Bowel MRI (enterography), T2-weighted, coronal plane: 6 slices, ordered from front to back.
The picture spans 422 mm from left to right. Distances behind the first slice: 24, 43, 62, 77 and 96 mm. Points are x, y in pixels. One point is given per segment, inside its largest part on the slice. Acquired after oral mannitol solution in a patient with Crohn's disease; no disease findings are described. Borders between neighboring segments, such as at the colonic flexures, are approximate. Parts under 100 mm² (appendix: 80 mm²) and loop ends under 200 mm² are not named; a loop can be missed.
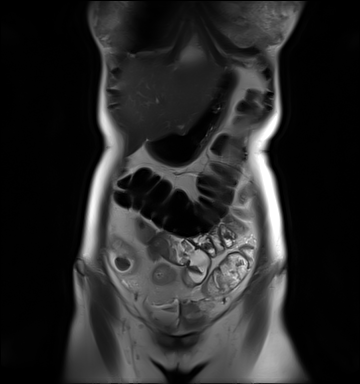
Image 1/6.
Stomach (175, 149), small intestine (228, 242), cecum (117, 253), transverse colon (144, 191), sigmoid colon (233, 269).
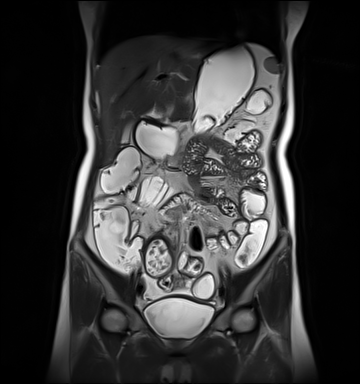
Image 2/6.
Stomach (226, 77), small intestine (261, 199), cecum (124, 260), ascending colon (110, 217), transverse colon (123, 177), descending colon (261, 226), sigmoid colon (251, 246).
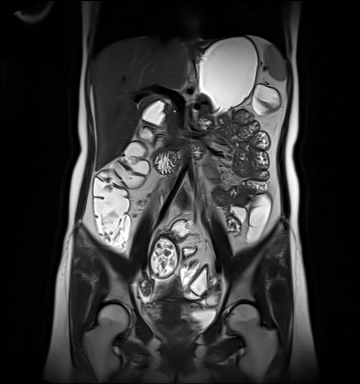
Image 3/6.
Stomach (226, 70), duodenum (166, 162), small intestine (242, 217), cecum (120, 242), ascending colon (111, 203), transverse colon (259, 104), descending colon (260, 211), sigmoid colon (200, 285).
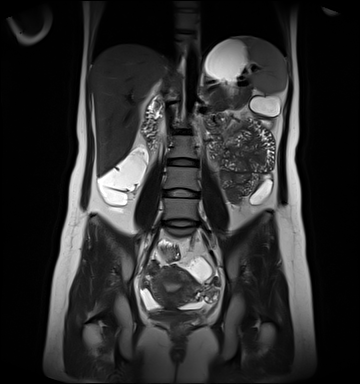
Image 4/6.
Stomach (224, 63), duodenum (153, 113), small intestine (264, 138), ascending colon (114, 186), descending colon (265, 108), sigmoid colon (200, 269), rectum (187, 322).
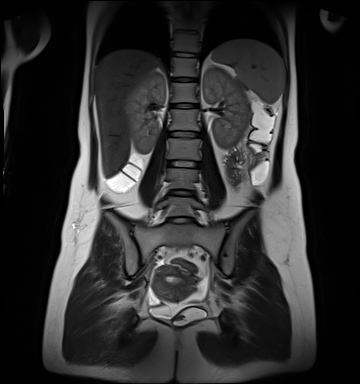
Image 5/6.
Small intestine (245, 153), ascending colon (127, 176), descending colon (263, 119), sigmoid colon (189, 265), rectum (190, 314).
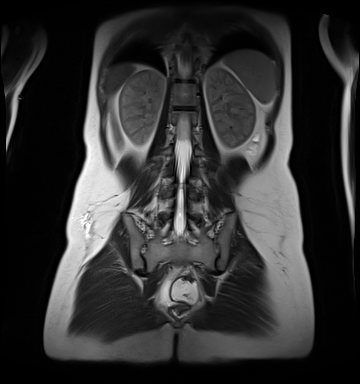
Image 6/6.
Descending colon (254, 144), sigmoid colon (185, 273), rectum (183, 290).
Summary: stomach on images 1, 2, 3 and 4; duodenum on images 3 and 4; small intestine on images 1, 2, 3, 4 and 5; cecum on images 1, 2 and 3; ascending colon on images 2, 3, 4 and 5; transverse colon on images 1, 2 and 3; descending colon on images 2, 3, 4, 5 and 6; sigmoid colon on images 1, 2, 3, 4, 5 and 6; rectum on images 4, 5 and 6.